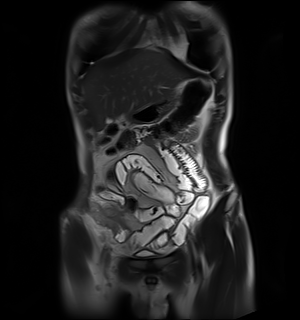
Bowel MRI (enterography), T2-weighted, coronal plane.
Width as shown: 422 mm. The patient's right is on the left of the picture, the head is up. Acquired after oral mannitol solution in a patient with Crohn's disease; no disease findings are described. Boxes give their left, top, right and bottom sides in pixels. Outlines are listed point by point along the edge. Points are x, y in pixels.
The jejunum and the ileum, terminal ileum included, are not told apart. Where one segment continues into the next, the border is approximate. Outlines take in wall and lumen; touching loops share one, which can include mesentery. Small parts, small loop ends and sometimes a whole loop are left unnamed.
Stomach: box left=128, top=101, right=174, bottom=124.
The small intestine (jejunum and ileum) lies at outline (193, 127) (198, 130) (198, 135) (191, 142) (195, 144) (197, 149) (196, 153) (193, 154) (192, 156) (207, 179) (208, 184) (206, 189) (203, 192) (197, 193) (190, 203) (180, 207) (181, 213) (172, 228) (169, 240) (164, 246) (154, 251) (142, 250) (137, 252) (130, 247) (127, 240) (121, 243) (116, 241) (112, 230) (103, 224) (108, 219) (103, 213) (105, 209) (115, 208) (119, 211) (119, 218) (131, 231) (139, 230) (144, 224) (138, 221) (131, 212) (125, 210) (116, 202) (106, 200) (98, 196) (95, 192) (95, 188) (98, 185) (106, 185) (106, 173) (116, 161) (127, 154) (137, 153) (144, 156) (163, 176) (163, 183) (175, 191) (177, 189) (176, 178) (166, 168) (158, 153) (151, 146) (144, 143) (143, 141) (149, 136) (159, 140) (164, 138) (174, 140) (175, 136) (181, 130), not counting the area inside outline (129, 172) (130, 172) (129, 177) (133, 186) (148, 198) (158, 202) (158, 204) (152, 204) (146, 207) (142, 207) (139, 206) (135, 197) (129, 194) (125, 194) (124, 187) (127, 182).
The transverse colon appears in 2 parts: outline (110, 123) (117, 124) (118, 131) (116, 134) (111, 137) (110, 141) (107, 144) (97, 144) (97, 139) (102, 138) (105, 135) (105, 129); outline (195, 80) (200, 81) (204, 85) (209, 85) (211, 87) (211, 94) (201, 111) (191, 123) (180, 128) (173, 135) (167, 135) (161, 138) (155, 138) (149, 135) (132, 149) (117, 150) (116, 153) (113, 155) (107, 155) (105, 153) (106, 149) (115, 146) (121, 133) (125, 129) (151, 126) (166, 118) (179, 103) (184, 86) (188, 82).
The sigmoid colon lies at outline (206, 192) (209, 192) (211, 195) (211, 205) (207, 212) (191, 227) (187, 234) (186, 240) (182, 245) (177, 246) (172, 244) (171, 235) (176, 224) (192, 203) (195, 197).